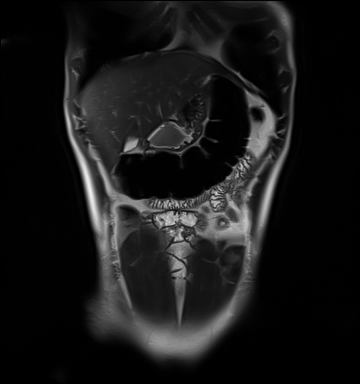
Coronal T2-weighted single-shot (HASTE) MR enterography.
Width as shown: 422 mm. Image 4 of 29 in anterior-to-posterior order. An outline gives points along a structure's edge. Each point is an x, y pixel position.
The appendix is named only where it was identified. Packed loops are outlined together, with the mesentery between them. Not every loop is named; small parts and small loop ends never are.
This slice shows the stomach on both sides of the midline, the small bowel on both sides of the midline, the transverse colon on both sides of the midline and the descending colon to the left of the midline.
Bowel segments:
- Stomach: outline 201,88 204,92 207,114 202,122 202,130 197,139 179,151 146,149 143,146 143,140 148,132 166,119 176,119 178,111 183,103
- Small bowel: outline 120,205 128,205 132,207 135,209 136,214 125,219 122,218 117,210; outline 246,153 252,157 252,168 250,177 247,180 236,182 237,186 242,187 240,192 241,200 239,203 236,203 229,193 225,195 227,205 235,211 237,219 235,221 230,220 224,228 218,228 216,224 217,218 220,216 226,217 226,212 213,211 210,208 204,214 207,225 203,230 197,230 196,233 212,244 212,251 199,258 197,264 189,270 186,279 180,287 175,285 170,278 163,256 164,251 158,246 154,235 146,232 142,227 141,215 157,210 148,206 149,200 155,198 183,200 207,197 213,186 234,179 236,165, minus the area inside outline 199,206 201,206 201,211 198,211 197,210 191,209 193,209 194,208 196,208
- Transverse colon: outline 222,78 230,80 244,91 247,98 247,113 250,123 250,134 246,150 233,166 231,172 222,181 211,186 200,195 183,199 172,197 133,199 117,190 114,171 122,154 153,153 160,150 180,154 187,148 198,144 209,119 211,88
- Descending colon: outline 232,246 243,247 240,271 235,279 229,278 228,275 231,270 231,265 226,262 228,259 227,250; outline 253,107 258,107 263,111 264,118 261,122 256,122 253,119 251,115 251,109